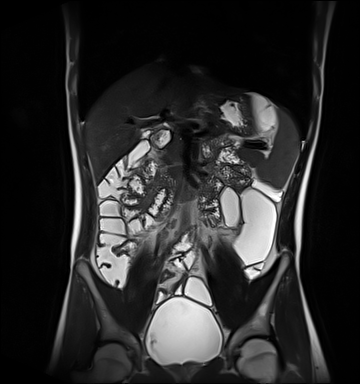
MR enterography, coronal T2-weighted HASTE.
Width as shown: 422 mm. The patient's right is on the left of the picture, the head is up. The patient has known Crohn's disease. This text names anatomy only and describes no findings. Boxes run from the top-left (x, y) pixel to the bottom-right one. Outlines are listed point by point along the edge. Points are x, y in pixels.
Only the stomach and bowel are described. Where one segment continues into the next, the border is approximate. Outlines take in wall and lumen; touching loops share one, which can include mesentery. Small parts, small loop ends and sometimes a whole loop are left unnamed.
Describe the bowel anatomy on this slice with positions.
The stomach is seen at box (217, 93) to (275, 137).
The duodenum lies in 3 separate regions: box (148, 127) to (173, 149); box (167, 177) to (176, 189); box (201, 139) to (218, 162).
The small intestine lies in 6 separate regions: outline 148,157 158,162 160,170 165,176 166,187 173,194 172,205 168,212 161,217 159,222 135,238 138,246 132,257 130,257 125,251 116,255 113,252 114,249 128,239 127,224 122,216 123,205 121,199 128,187 130,177 141,166 143,160; outline 181,278 183,278 181,291 183,295 172,295 161,303 155,304 157,290 159,288 163,288 169,291 173,284; box (160, 269) to (174, 281); box (167, 231) to (197, 272); outline 227,136 239,143 237,153 250,166 252,176 250,177 249,184 242,188 238,193 226,185 217,193 216,199 220,207 220,217 223,222 220,226 210,227 206,226 201,220 198,198 203,182 213,168 220,139; outline 263,262 265,264 262,271 256,273 250,279 248,279 247,276 241,270 243,268 247,268.
The cecum is seen at outline 114,246 115,246 112,251 114,255 118,256 125,252 130,258 130,268 125,277 125,284 121,288 114,287 107,283 100,274 95,262 95,257 105,256.
The ascending colon occupies outline 141,140 146,141 149,150 142,158 139,167 128,177 126,188 119,199 120,214 126,224 127,239 125,242 112,246 105,255 95,256 99,202 96,187 111,166 123,155 126,155.
The descending colon lies in 2 separate regions: outline 251,177 255,177 268,184 273,185 278,191 282,192 281,199 276,203 278,211 274,203 265,194 253,187 248,186 250,184; box (258, 106) to (276, 131).
The sigmoid colon appears in 2 parts: box (182, 275) to (213, 307); outline 225,186 232,189 238,195 245,187 253,188 265,195 278,212 274,239 268,256 266,259 257,258 245,264 263,261 260,263 241,268 242,265 232,248 232,244 239,237 237,235 240,230 227,227 221,217 222,207 217,199 218,193, minus the area inside outline 241,218 241,227 240,227 240,222 241,221.